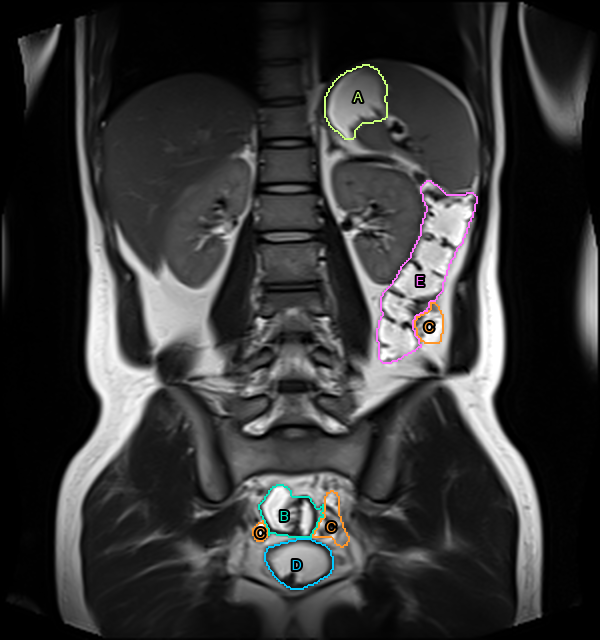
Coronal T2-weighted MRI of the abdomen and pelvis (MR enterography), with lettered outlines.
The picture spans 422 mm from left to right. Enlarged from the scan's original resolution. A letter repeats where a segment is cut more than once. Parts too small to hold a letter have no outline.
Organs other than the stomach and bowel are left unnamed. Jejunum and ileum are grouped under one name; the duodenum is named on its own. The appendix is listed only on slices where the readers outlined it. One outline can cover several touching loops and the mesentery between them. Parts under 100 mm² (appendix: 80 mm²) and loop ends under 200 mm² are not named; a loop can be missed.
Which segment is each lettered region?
A: stomach
B: sigmoid colon
C: small bowel
D: rectum
E: descending colon